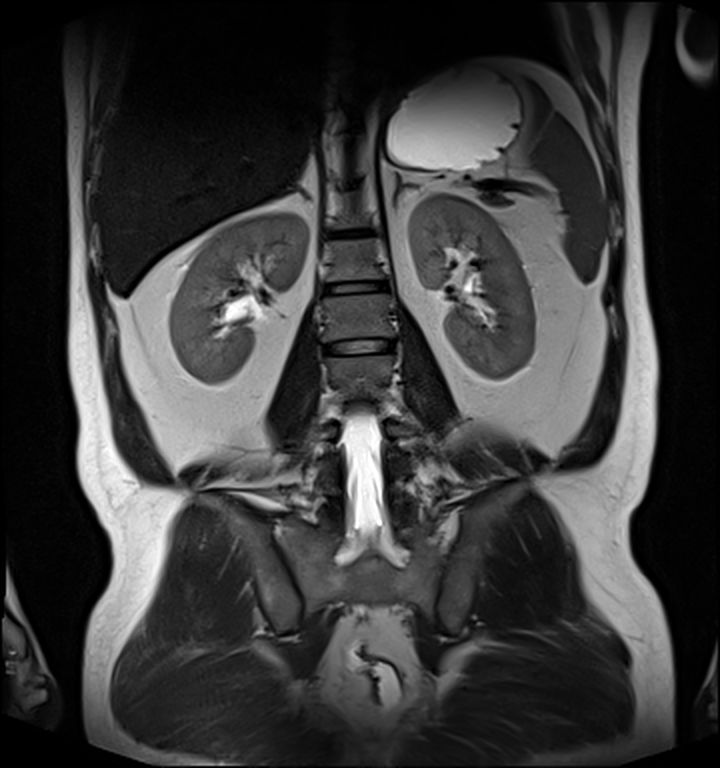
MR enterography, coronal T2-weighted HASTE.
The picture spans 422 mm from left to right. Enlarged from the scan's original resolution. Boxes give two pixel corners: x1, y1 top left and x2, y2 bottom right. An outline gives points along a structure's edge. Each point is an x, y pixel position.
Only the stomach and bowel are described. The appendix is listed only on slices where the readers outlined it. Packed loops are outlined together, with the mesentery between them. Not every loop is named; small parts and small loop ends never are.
Seen on this image: the stomach and the rectum.
Gastrointestinal tract on this slice:
- Stomach: box x1=382 y1=62 x2=523 y2=173
- Rectum: outline 352,640 361,640 368,654 393,662 401,672 405,697 395,709 378,709 370,697 370,680 363,673 348,671 344,654